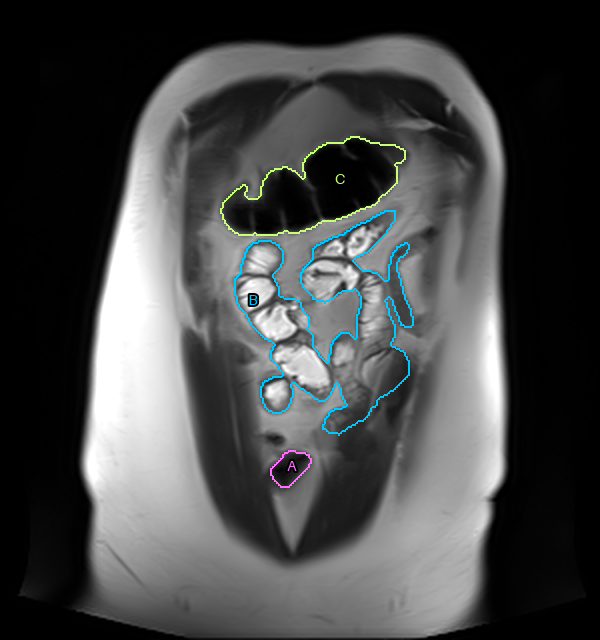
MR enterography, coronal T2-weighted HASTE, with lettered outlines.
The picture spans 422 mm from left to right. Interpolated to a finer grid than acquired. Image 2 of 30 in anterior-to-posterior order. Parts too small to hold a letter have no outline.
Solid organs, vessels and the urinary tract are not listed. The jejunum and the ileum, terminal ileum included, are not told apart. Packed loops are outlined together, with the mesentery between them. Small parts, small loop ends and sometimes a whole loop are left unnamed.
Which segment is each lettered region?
A: sigmoid colon
B: small bowel
C: transverse colon